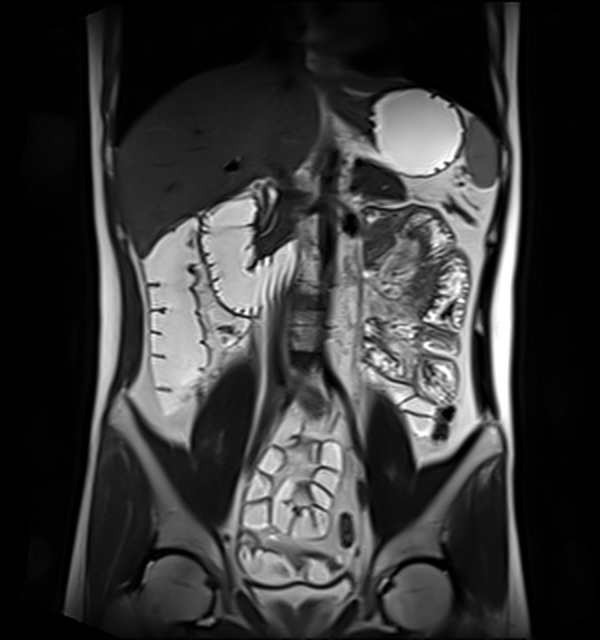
Bowel MRI (enterography), T2-weighted, coronal plane.
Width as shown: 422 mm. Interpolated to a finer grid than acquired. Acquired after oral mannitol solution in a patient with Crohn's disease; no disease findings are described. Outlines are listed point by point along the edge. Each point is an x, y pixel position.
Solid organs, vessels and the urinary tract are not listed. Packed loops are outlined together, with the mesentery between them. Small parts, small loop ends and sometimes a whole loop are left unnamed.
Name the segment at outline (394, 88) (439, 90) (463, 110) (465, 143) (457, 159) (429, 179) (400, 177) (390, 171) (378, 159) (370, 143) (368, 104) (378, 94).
Stomach.
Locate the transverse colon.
Outline (188, 216) (197, 216) (197, 249) (203, 258) (201, 265) (175, 255) (153, 259) (144, 257) (144, 252) (162, 232) (177, 226).
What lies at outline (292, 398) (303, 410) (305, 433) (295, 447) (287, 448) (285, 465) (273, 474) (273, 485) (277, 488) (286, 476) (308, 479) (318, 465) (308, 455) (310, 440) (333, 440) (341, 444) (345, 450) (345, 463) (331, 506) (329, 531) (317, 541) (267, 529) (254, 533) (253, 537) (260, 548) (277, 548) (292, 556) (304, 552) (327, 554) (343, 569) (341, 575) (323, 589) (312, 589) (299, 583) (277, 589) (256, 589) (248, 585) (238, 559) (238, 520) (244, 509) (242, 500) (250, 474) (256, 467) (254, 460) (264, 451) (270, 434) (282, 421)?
Jejunum/ileum.
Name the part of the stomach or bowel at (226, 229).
Duodenum.
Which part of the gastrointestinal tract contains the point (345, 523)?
Sigmoid colon.
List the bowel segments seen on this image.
Seen on this image: the stomach to the left of the midline, the duodenum on both sides of the midline, the jejunum/ileum on both sides of the midline, the ascending colon to the right of the midline, the transverse colon to the right of the midline, the descending colon to the left of the midline and the sigmoid colon to the left of the midline.